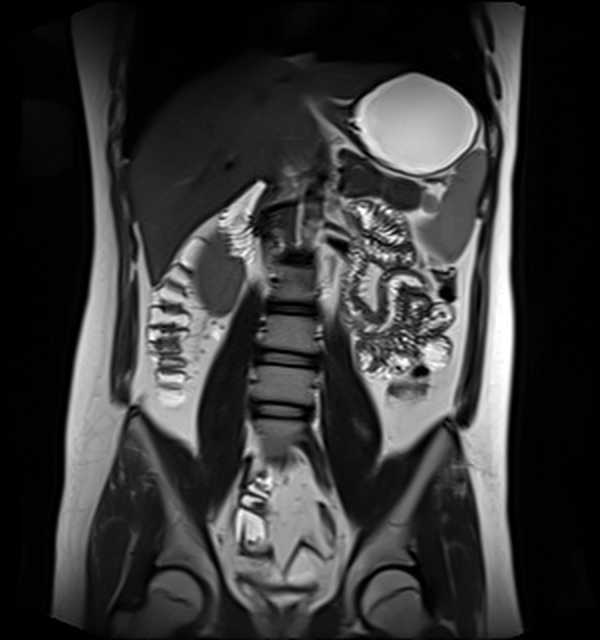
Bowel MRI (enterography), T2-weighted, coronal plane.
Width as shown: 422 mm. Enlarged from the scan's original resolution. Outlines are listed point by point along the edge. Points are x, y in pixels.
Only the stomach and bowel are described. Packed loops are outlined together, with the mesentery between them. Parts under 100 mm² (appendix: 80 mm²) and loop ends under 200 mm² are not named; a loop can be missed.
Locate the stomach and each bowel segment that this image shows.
This slice shows the stomach on the patient's left, the duodenum, the small intestine on both sides of the midline, the ascending colon on the patient's right, the descending colon on the patient's left and the sigmoid colon.
The stomach lies at outline 408,70 425,72 455,86 469,98 479,114 479,131 471,149 451,167 433,175 406,175 380,167 362,151 350,125 352,106 360,94 374,84.
The duodenum is seen at outline 260,176 267,180 267,189 251,216 251,225 255,232 255,259 246,263 230,253 226,238 216,229 216,216 254,178.
The small intestine lies in 2 separate regions: outline 262,470 271,472 275,485 267,500 267,539 261,549 250,551 240,547 234,539 230,518 238,505 240,492; outline 358,200 381,200 405,216 417,252 415,269 427,278 427,293 432,300 445,302 453,308 455,319 445,330 445,335 451,340 451,357 443,369 430,371 423,363 416,363 409,373 391,379 372,377 360,371 354,349 356,338 346,323 342,303 342,278 348,269 346,256 358,235 356,226 342,206, not counting the area inside outline 370,266 375,266 381,270 375,284 375,305 370,305 366,301 368,299 368,280 366,278.
Ascending colon: outline 194,236 201,236 205,245 193,266 187,288 185,307 191,314 189,333 179,340 181,355 187,360 183,368 187,374 183,384 187,397 179,405 166,405 158,395 160,388 154,381 156,366 148,355 146,316 152,290 164,279 168,268 178,261 184,244.
Descending colon, 2 separate parts: outline 418,364 423,364 429,370 425,378 429,386 427,393 423,397 415,399 388,397 386,395 388,384 413,382 412,370; outline 450,266 457,270 457,297 455,301 448,303 438,295 440,284 430,270 445,270.
The sigmoid colon lies in 2 separate regions: outline 300,538 315,546 323,556 323,569 309,585 303,587 282,583 278,574 261,561 240,553 240,548 255,552 271,544 275,548 275,563 278,568 283,568; outline 318,502 323,502 327,506 335,522 335,539 333,541 328,541 328,530 322,523.